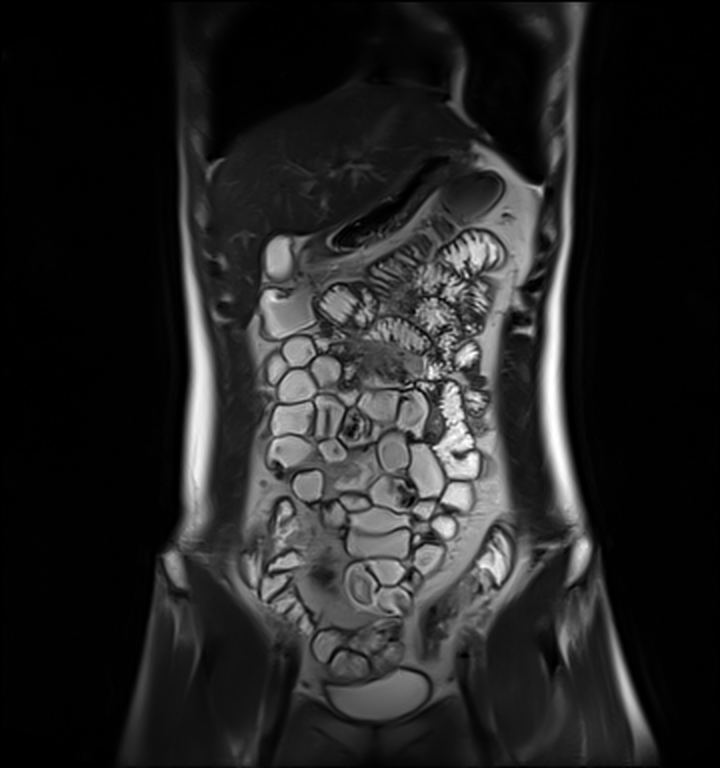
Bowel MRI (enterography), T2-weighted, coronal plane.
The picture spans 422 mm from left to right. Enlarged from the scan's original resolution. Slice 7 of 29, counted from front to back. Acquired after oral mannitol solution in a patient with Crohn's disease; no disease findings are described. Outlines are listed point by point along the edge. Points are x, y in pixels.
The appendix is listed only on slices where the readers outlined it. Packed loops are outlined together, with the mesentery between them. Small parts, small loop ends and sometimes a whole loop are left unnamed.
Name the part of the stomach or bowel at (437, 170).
Stomach.
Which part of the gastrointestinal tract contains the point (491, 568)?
Sigmoid colon.
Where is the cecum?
Outline 256,534 261,534 267,542 261,583 255,589 246,589 238,575 238,552.
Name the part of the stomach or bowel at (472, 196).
Transverse colon.
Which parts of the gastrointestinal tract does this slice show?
Seen on this image: the stomach on both sides of the midline, the small intestine on both sides of the midline, the cecum to the right of the midline, the transverse colon on both sides of the midline and the sigmoid colon to the left of the midline.